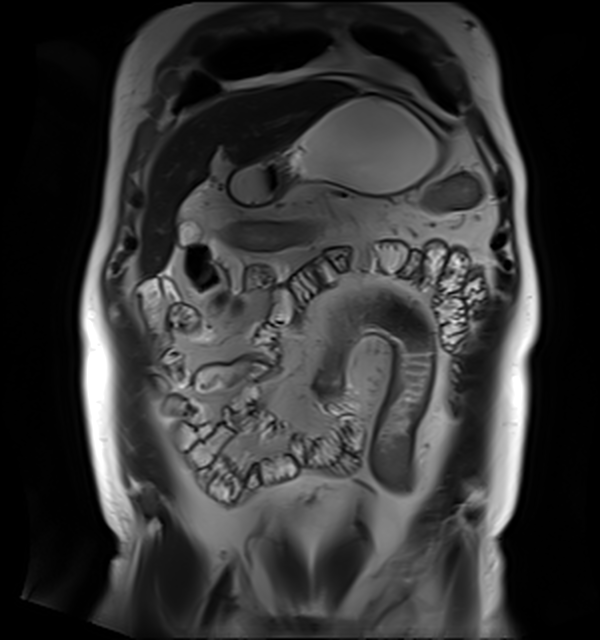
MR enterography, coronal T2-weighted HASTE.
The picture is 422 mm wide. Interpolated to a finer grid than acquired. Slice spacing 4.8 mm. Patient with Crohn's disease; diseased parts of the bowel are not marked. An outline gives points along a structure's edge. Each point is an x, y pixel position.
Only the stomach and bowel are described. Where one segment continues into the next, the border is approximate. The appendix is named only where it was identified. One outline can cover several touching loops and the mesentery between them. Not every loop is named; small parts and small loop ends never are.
{"stomach": "outline (364, 92) (379, 92) (403, 102) (447, 142) (447, 157) (437, 173) (419, 187) (391, 197) (364, 197) (329, 183) (294, 185) (261, 207) (238, 205) (228, 195) (228, 176) (232, 170) (281, 154) (330, 106)", "small bowel": "outline (210, 236) (219, 236) (229, 244) (244, 264) (275, 262) (292, 270) (297, 270) (328, 246) (347, 244) (359, 254) (382, 238) (405, 240) (412, 248) (421, 248) (430, 238) (441, 238) (450, 246) (459, 244) (467, 248) (471, 261) (483, 268) (491, 309) (483, 319) (472, 317) (469, 322) (475, 371) (463, 394) (461, 411) (454, 413) (450, 407) (450, 388) (458, 382) (450, 375) (452, 356) (440, 347) (438, 324) (430, 307) (432, 292) (424, 293) (411, 281) (393, 275) (350, 269) (337, 278) (333, 287) (324, 289) (307, 304) (299, 325) (286, 325) (279, 330) (279, 369) (259, 382) (259, 403) (285, 422) (287, 429) (267, 443) (260, 441) (255, 433) (242, 431) (223, 448) (223, 455) (236, 464) (247, 466) (266, 456) (285, 452) (288, 438) (294, 432) (310, 438) (323, 436) (336, 420) (320, 409) (318, 400) (335, 404) (345, 396) (365, 428) (361, 467) (347, 477) (334, 477) (319, 469) (304, 467) (295, 479) (260, 487) (244, 495) (235, 505) (224, 505) (208, 497) (196, 483) (194, 472) (184, 456) (174, 447) (170, 433) (174, 418) (162, 415) (162, 394) (154, 381) (154, 374) (160, 371) (154, 356) (164, 337) (164, 316) (170, 302) (162, 299) (153, 309) (144, 311) (138, 303) (136, 286) (152, 276) (171, 276) (181, 299) (197, 308) (203, 323) (213, 328) (215, 339) (211, 343) (200, 343) (183, 333) (175, 336) (173, 347) (183, 354) (188, 370) (193, 372) (208, 362) (233, 362) (253, 352) (250, 336) (270, 309) (270, 292) (254, 289) (239, 295) (232, 293) (232, 300) (239, 298) (245, 304) (245, 311) (239, 319) (232, 317) (231, 301) (221, 311) (214, 311) (212, 304) (218, 296) (230, 291) (220, 268) (217, 268) (219, 283) (209, 291) (196, 291) (184, 271) (186, 248) (207, 244), minus the area inside outline (240, 380) (243, 380) (243, 385) (239, 393) (221, 408) (219, 419) (212, 421) (208, 417) (204, 402) (198, 396) (219, 392) and outline (184, 390) (189, 390) (190, 392) (193, 392) (195, 395) (192, 395) (191, 397) (188, 397) (187, 395) (184, 395) (184, 394) (182, 393)", "transverse colon": "outline (234, 220) (273, 220) (286, 224) (311, 222) (319, 230) (319, 239) (311, 247) (244, 253) (234, 249) (222, 237) (224, 226); outline (456, 172) (471, 172) (483, 180) (483, 201) (473, 209) (456, 209) (443, 215) (426, 213) (422, 207) (426, 188)", "sigmoid colon": "outline (356, 288) (393, 288) (419, 300) (431, 314) (439, 336) (437, 385) (413, 442) (413, 459) (419, 478) (415, 495) (394, 497) (376, 481) (370, 469) (370, 438) (386, 382) (392, 373) (392, 346) (375, 333) (355, 340) (345, 378) (347, 391) (339, 401) (324, 403) (310, 389) (324, 337) (322, 320) (344, 294)"}